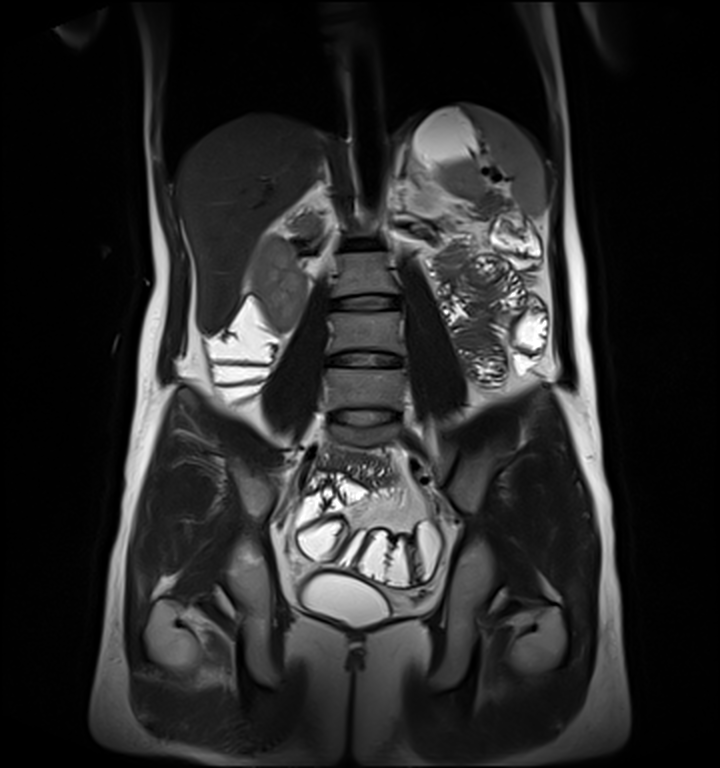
Coronal T2-weighted MRI of the abdomen and pelvis (MR enterography).
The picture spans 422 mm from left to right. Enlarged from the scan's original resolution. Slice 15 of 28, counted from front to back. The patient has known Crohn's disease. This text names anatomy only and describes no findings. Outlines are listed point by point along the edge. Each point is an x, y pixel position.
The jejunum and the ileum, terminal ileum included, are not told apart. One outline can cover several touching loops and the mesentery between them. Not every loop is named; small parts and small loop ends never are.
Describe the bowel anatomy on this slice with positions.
Seen on this image: the stomach on the patient's left, the small intestine on both sides of the midline, the ascending colon on the patient's right, the descending colon on the patient's left, the sigmoid colon on both sides of the midline and the rectum.
The stomach is seen at outline (446, 104) (457, 104) (469, 114) (479, 128) (483, 151) (469, 163) (428, 173) (410, 151) (410, 136) (428, 112).
The small intestine appears in 2 parts: outline (326, 444) (397, 462) (395, 467) (401, 476) (397, 485) (409, 492) (409, 499) (405, 503) (370, 501) (357, 507) (346, 505) (337, 513) (296, 525) (296, 508) (308, 491) (308, 478) (318, 469) (318, 450); outline (452, 232) (471, 232) (478, 252) (493, 252) (505, 258) (516, 272) (523, 270) (537, 278) (537, 283) (529, 288) (531, 297) (525, 309) (509, 326) (503, 340) (507, 379) (499, 389) (480, 389) (466, 375) (428, 277) (426, 260) (442, 251) (440, 236).
The ascending colon lies at outline (246, 292) (257, 296) (269, 327) (281, 343) (255, 399) (230, 405) (210, 381) (202, 338) (232, 319).
The descending colon appears in 2 parts: outline (510, 208) (519, 208) (541, 238) (543, 261) (531, 271) (514, 269) (488, 239) (492, 220); outline (532, 296) (543, 300) (549, 314) (547, 345) (539, 363) (525, 375) (518, 375) (510, 363) (512, 350) (508, 336) (510, 326) (526, 309).
The sigmoid colon lies at outline (334, 514) (345, 516) (350, 532) (376, 526) (385, 526) (392, 532) (411, 532) (418, 520) (433, 520) (445, 538) (435, 577) (425, 585) (392, 589) (368, 585) (369, 581) (337, 563) (308, 561) (294, 543) (296, 528).
The rectum lies at outline (316, 570) (347, 572) (369, 582) (368, 586) (377, 586) (391, 600) (393, 613) (377, 625) (352, 629) (317, 611) (304, 609) (298, 601) (298, 588).